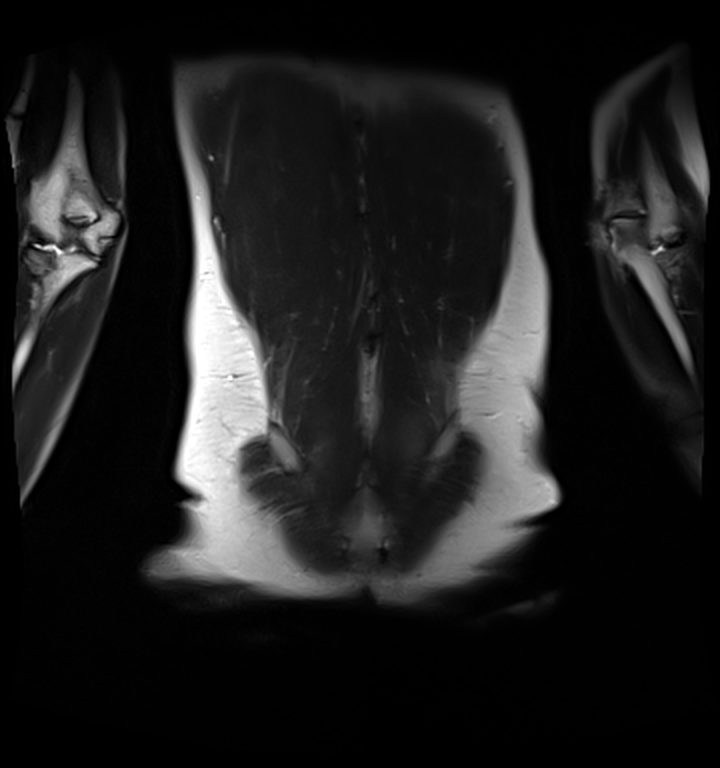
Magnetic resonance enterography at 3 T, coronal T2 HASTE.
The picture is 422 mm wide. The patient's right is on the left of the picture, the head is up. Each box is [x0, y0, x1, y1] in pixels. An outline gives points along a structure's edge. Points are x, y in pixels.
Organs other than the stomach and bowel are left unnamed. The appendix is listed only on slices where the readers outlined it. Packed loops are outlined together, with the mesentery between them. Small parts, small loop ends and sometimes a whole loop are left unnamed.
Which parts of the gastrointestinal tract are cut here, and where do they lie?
This image shows no part of the stomach, small intestine, colon or rectum.